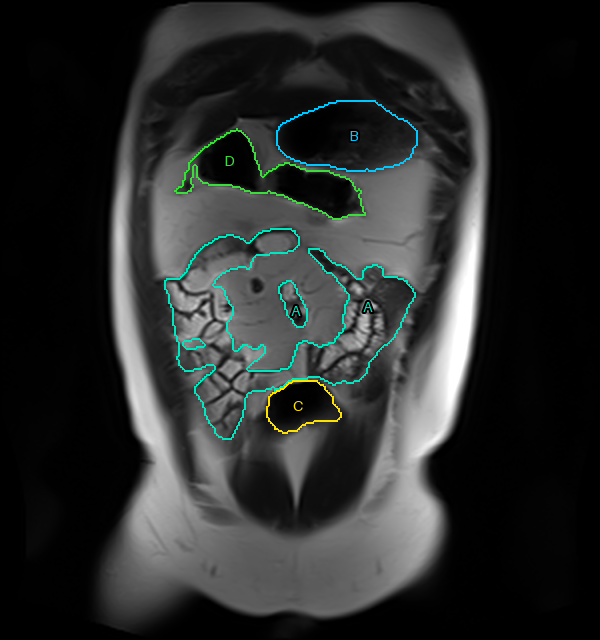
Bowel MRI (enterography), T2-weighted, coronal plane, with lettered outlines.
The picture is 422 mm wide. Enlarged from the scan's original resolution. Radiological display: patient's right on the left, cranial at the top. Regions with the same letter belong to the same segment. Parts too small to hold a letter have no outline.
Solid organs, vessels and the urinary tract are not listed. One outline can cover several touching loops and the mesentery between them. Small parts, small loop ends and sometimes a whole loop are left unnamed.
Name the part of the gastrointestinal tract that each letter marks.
A: small intestine (jejunum and ileum)
B: stomach
C: sigmoid colon
D: transverse colon